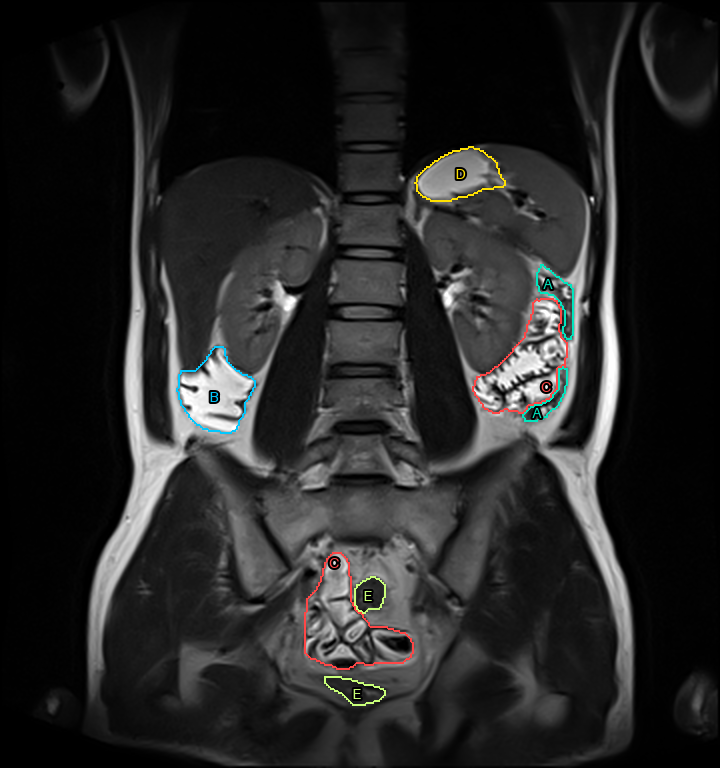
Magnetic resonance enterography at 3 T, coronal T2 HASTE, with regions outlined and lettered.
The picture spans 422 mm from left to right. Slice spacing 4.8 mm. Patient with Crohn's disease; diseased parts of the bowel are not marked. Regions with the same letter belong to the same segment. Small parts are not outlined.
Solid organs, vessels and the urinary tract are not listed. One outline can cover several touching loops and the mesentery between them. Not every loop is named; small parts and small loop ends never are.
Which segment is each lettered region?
A: descending colon
B: ascending colon
C: small intestine (jejunum and ileum)
D: stomach
E: rectum